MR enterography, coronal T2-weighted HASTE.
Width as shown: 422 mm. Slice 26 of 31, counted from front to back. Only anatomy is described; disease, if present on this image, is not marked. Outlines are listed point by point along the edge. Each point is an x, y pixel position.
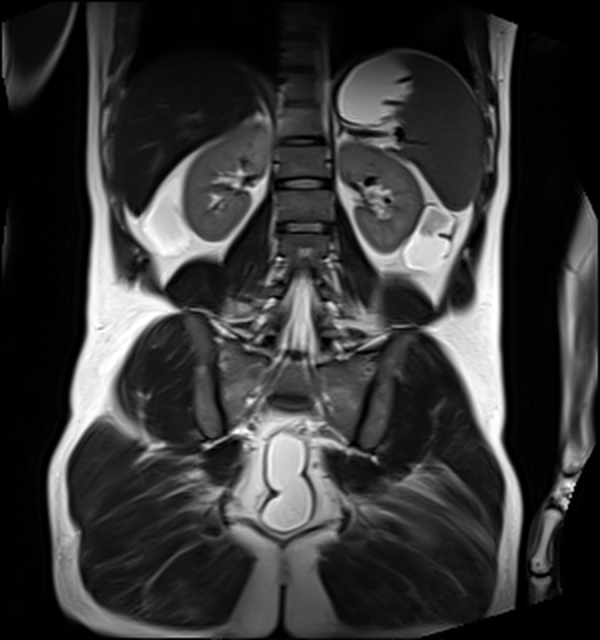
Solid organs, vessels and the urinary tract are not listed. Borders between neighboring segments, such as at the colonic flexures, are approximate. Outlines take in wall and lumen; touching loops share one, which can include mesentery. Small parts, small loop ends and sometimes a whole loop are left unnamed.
The slice passes through the stomach on the patient's left, the ascending colon on the patient's right, the descending colon on the patient's left, the sigmoid colon and the rectum.
The stomach is seen at outline (382, 52) (395, 54) (409, 68) (413, 78) (411, 93) (397, 112) (399, 125) (389, 133) (350, 129) (336, 119) (336, 110) (332, 107) (334, 84) (356, 62).
The ascending colon occupies outline (166, 196) (171, 198) (181, 212) (193, 241) (183, 257) (160, 261) (152, 253) (150, 244) (144, 237) (142, 216) (161, 204).
The descending colon is seen at outline (428, 200) (441, 204) (448, 214) (457, 216) (455, 241) (443, 265) (431, 271) (414, 273) (402, 265) (400, 248) (410, 237) (422, 210) (428, 207).
Sigmoid colon: outline (276, 430) (291, 430) (297, 439) (289, 443) (266, 445).
The rectum lies at outline (296, 440) (307, 444) (305, 469) (317, 490) (317, 515) (295, 533) (278, 535) (268, 531) (258, 519) (258, 510) (270, 495) (262, 483) (262, 456) (268, 444) (289, 444).